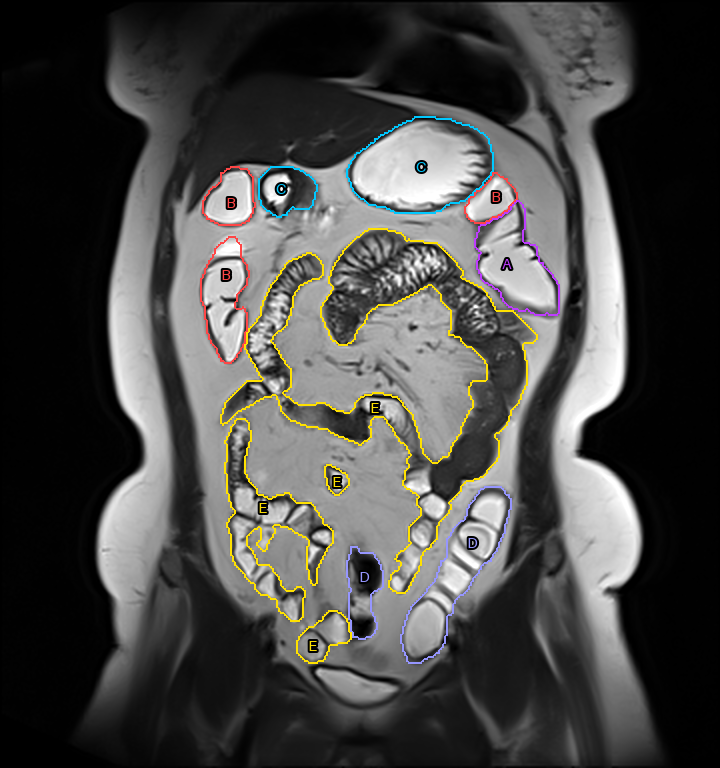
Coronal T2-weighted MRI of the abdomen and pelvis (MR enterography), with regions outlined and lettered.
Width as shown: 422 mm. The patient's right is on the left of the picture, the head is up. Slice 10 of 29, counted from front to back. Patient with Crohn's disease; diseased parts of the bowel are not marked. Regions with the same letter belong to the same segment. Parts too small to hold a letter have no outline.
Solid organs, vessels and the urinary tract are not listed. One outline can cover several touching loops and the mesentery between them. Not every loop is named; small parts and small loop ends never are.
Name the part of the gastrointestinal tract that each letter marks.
A: descending colon
B: transverse colon
C: stomach
D: sigmoid colon
E: small bowel